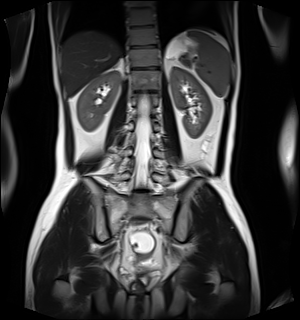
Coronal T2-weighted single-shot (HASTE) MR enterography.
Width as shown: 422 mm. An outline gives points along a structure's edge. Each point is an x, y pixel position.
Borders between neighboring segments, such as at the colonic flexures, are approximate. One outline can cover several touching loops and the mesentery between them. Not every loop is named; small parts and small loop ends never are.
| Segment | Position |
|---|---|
| stomach | outline (182, 32) (186, 32) (188, 36) (196, 40) (198, 42) (197, 47) (191, 49) (175, 59) (166, 58) (164, 53) (167, 44) (173, 37) |
| descending colon | outline (210, 131) (212, 131) (213, 134) (211, 138) (209, 150) (205, 156) (202, 157) (201, 144) |
| sigmoid colon | outline (148, 259) (152, 260) (153, 264) (152, 264) (151, 265) (145, 265) (142, 263) (143, 261) (147, 260) |
| rectum | outline (135, 230) (147, 230) (156, 240) (156, 246) (151, 256) (148, 258) (139, 259) (132, 250) (132, 247) (129, 243) (129, 235); outline (141, 271) (147, 272) (150, 278) (149, 283) (140, 292) (132, 291) (129, 288) (129, 285) (135, 279) (136, 273) |